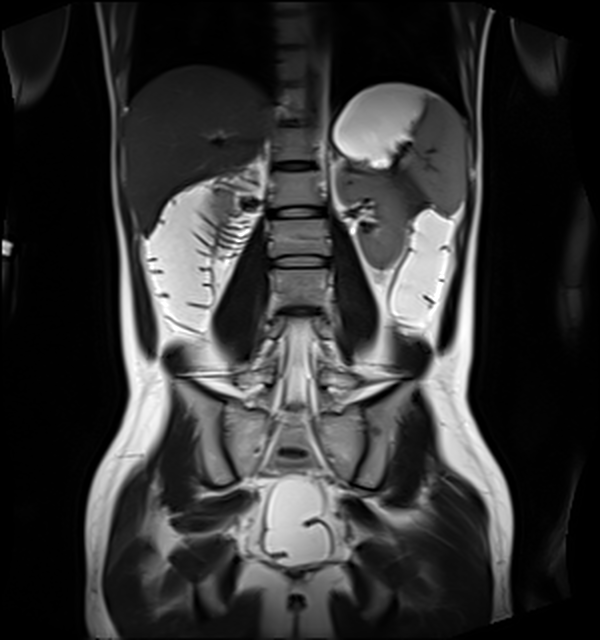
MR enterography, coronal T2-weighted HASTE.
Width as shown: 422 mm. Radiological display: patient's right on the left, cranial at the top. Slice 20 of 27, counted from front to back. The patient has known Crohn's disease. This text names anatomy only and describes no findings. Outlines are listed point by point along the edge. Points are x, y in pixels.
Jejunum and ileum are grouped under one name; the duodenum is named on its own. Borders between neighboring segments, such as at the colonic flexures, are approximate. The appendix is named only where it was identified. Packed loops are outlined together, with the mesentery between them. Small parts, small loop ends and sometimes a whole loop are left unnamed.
This slice shows the stomach on the left side, the duodenum on the right side, the ascending colon on the right side, the descending colon on the left side, the sigmoid colon and the rectum.
{"stomach": "outline (384, 80) (403, 80) (423, 86) (427, 90) (427, 101) (423, 117) (413, 128) (413, 141) (401, 148) (389, 169) (376, 171) (340, 155) (328, 139) (328, 128) (336, 112) (352, 94)", "duodenum": "outline (244, 166) (251, 166) (255, 170) (257, 187) (251, 193) (242, 195) (237, 200) (237, 205) (242, 212) (255, 216) (253, 229) (241, 253) (227, 265) (222, 265) (216, 261) (212, 246) (216, 230) (236, 207) (236, 200) (231, 191) (218, 189) (214, 180) (218, 176) (237, 172)", "ascending colon": "outline (198, 182) (213, 182) (215, 186) (211, 200) (215, 220) (215, 237) (211, 246) (215, 299) (209, 329) (201, 339) (190, 343) (178, 337) (162, 315) (148, 277) (142, 238) (152, 229) (164, 202)", "descending colon": "outline (424, 208) (433, 208) (438, 214) (455, 220) (451, 261) (431, 321) (423, 331) (404, 337) (398, 333) (396, 322) (388, 311) (386, 292) (406, 251) (410, 224)", "sigmoid colon": "outline (288, 474) (301, 474) (315, 480) (325, 494) (325, 507) (321, 503) (298, 503) (270, 493) (270, 488)", "rectum": "outline (268, 494) (298, 504) (321, 504) (325, 508) (323, 519) (335, 536) (335, 551) (325, 563) (303, 569) (284, 569) (262, 553) (258, 536)"}